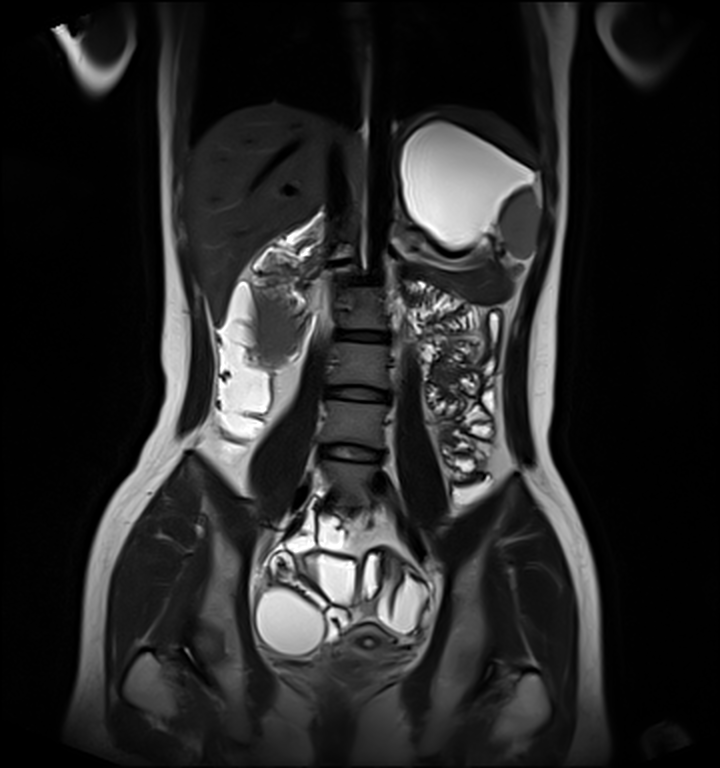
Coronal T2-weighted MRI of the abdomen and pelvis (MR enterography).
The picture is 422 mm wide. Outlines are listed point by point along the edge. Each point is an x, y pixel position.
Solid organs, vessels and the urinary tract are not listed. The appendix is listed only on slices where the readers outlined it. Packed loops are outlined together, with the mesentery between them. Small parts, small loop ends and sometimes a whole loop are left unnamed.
The slice passes through the stomach to the left of the midline, the duodenum on both sides of the midline, the jejunum/ileum on both sides of the midline, the ascending colon to the right of the midline, the transverse colon on both sides of the midline and the sigmoid colon.
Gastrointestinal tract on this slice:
- Stomach: outline 432,116 493,138 508,154 537,170 537,181 531,189 520,189 505,200 497,216 499,227 477,249 457,259 434,253 398,205 398,144
- Duodenum: outline 322,204 327,204 329,212 329,235 325,243 305,263 287,268 288,272 301,278 299,293 309,304 309,315 296,327 294,318 288,317 286,308 277,297 266,299 248,281 248,274 252,271 250,258; outline 410,278 427,280 441,288 441,293 429,301 423,295 417,301 406,301 400,290 404,280
- Jejunum/ileum: outline 314,496 319,496 317,507 320,510 331,510 341,516 347,526 347,543 337,551 326,551 318,545 296,557 295,577 311,586 330,604 339,604 349,610 351,627 339,634 339,643 322,641 326,618 312,600 287,585 278,585 268,568 262,565 264,554 298,527 304,508; outline 442,292 449,292 452,298 463,296 466,306 481,304 489,308 479,327 454,331 445,342 445,347 449,348 458,340 471,340 477,344 477,353 459,369 446,369 440,359 429,370 429,375 444,390 446,382 462,370 483,372 483,389 495,390 495,435 485,461 477,466 473,475 454,471 438,457 438,442 454,441 450,435 454,420 438,419 428,411 416,359 418,342 434,326 442,320 447,322 455,318 466,306 456,307 453,313 428,321 421,333 416,333 406,321 406,310 414,302 429,302
- Ascending colon: outline 224,320 253,322 257,326 257,343 251,349 273,376 271,407 259,416 263,431 241,449 224,447 214,421 218,365 214,328
- Transverse colon: outline 236,280 251,284 259,323 224,319; outline 492,308 503,312 503,335 499,365 491,383 486,385 484,372 480,371 480,360 486,349 486,316
- Sigmoid colon: outline 318,546 326,552 351,554 358,562 374,546 387,546 405,558 431,586 431,605 421,620 425,631 417,637 400,635 384,629 375,615 354,621 347,607 320,595 302,565 302,558; outline 456,472 468,478 476,472 485,472 493,478 493,487 471,505 454,507 448,499 448,484